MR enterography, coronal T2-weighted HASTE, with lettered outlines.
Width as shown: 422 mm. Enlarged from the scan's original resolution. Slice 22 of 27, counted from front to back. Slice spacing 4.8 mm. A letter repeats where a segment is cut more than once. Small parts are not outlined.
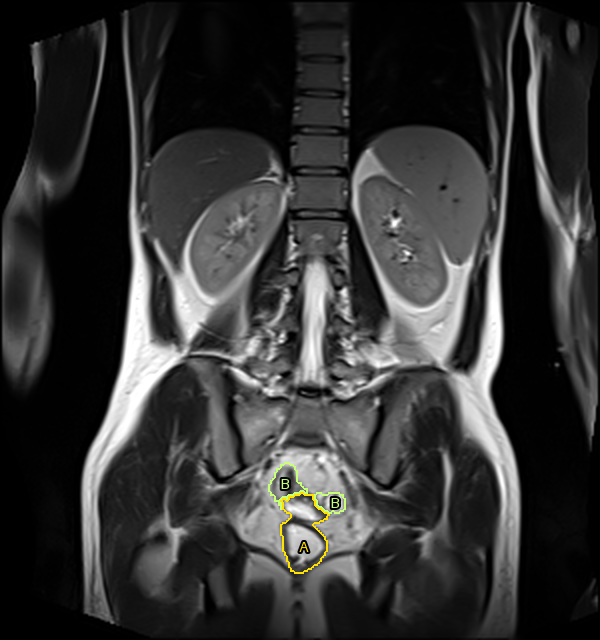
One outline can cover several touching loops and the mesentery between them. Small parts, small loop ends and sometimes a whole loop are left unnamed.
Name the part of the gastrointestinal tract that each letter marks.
A: rectum
B: sigmoid colon